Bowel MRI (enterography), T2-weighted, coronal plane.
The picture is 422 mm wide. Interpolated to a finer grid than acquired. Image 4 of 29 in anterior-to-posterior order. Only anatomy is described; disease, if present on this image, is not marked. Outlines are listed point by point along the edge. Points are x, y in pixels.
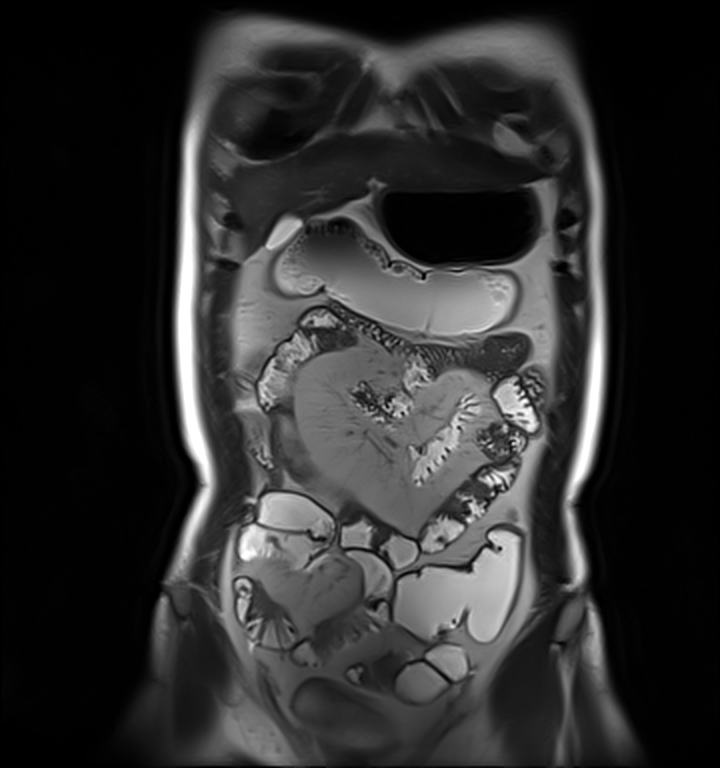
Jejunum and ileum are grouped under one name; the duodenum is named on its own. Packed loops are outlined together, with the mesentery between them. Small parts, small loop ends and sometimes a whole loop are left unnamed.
This slice shows the stomach, the small bowel on both sides of the midline, the transverse colon on both sides of the midline, the descending colon to the left of the midline and the sigmoid colon.
The stomach lies at outline 512,186 533,188 539,200 541,227 531,249 509,263 471,267 416,265 394,251 374,219 372,202 386,188 471,192.
The small bowel appears in 3 parts: outline 320,304 335,304 360,318 373,320 414,344 461,346 496,334 523,332 533,344 525,365 541,366 545,397 541,404 541,431 529,440 521,454 521,469 513,485 500,493 485,515 459,539 439,553 422,553 395,574 389,594 389,625 377,635 362,637 334,651 319,667 298,667 287,653 252,645 246,639 232,611 232,578 245,574 259,580 269,597 289,614 299,637 305,638 314,633 320,622 351,610 360,601 362,572 353,561 340,555 335,543 331,551 337,554 339,563 311,575 290,571 275,561 238,563 234,559 234,538 240,527 244,498 252,485 248,450 236,414 260,410 253,399 236,399 230,376 244,371 242,356 254,348 271,352 294,331 296,318 306,308, minus the area inside outline 360,334 401,362 401,383 397,389 378,393 369,381 358,379 347,390 353,405 372,424 388,432 403,424 412,415 414,394 450,370 471,370 485,376 491,382 489,397 501,416 499,421 478,427 475,432 475,445 487,461 478,465 431,512 415,537 380,519 354,499 349,487 330,483 310,461 298,433 294,399 298,370 322,354 355,346 and outline 284,472 294,482 297,482 304,490 307,490 312,494 317,494 320,498 323,498 337,513 334,513 323,503 320,503 317,499 314,499 307,493 302,493 301,491 296,491 295,489 284,489 283,487 280,487 280,476; outline 438,642 463,646 469,658 469,673 429,703 406,703 391,693 356,687 344,679 346,666 354,662 371,662 390,650 404,660 413,660; outline 464,394 475,394 481,402 483,411 477,423 463,434 459,447 447,458 445,465 429,481 416,487 410,479 408,446 429,440 450,419 456,402.
The transverse colon is seen at outline 334,214 353,218 392,260 403,260 422,270 511,270 521,282 521,299 513,319 479,335 438,339 360,317 321,293 280,299 268,291 264,274 278,248 300,226.
The descending colon occupies outline 510,508 519,510 519,527 525,532 523,581 514,579 499,565 476,553 484,543 484,532 494,522 505,520.
Sigmoid colon: outline 474,552 523,582 517,605 495,641 476,643 460,625 448,631 441,641 424,643 390,621 390,594 398,574 430,562 463,564.